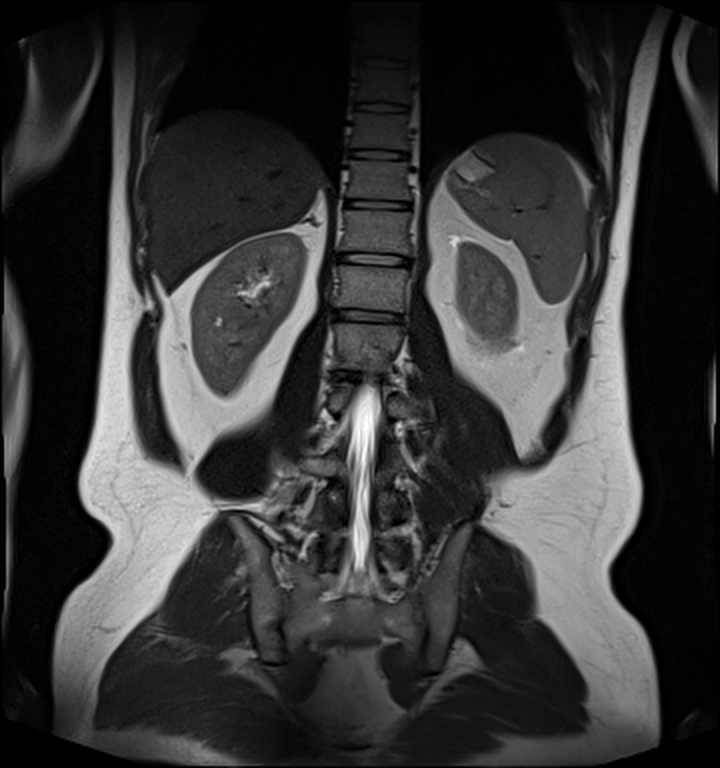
Bowel MRI (enterography), T2-weighted, coronal plane.
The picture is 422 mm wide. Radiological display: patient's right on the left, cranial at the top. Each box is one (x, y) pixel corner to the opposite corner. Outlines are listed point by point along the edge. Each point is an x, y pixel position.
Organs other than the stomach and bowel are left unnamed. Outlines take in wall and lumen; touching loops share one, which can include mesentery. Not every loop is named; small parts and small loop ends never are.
Seen on this image: the stomach on the left side.
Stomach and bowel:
- Stomach: box (448, 148) to (495, 183)